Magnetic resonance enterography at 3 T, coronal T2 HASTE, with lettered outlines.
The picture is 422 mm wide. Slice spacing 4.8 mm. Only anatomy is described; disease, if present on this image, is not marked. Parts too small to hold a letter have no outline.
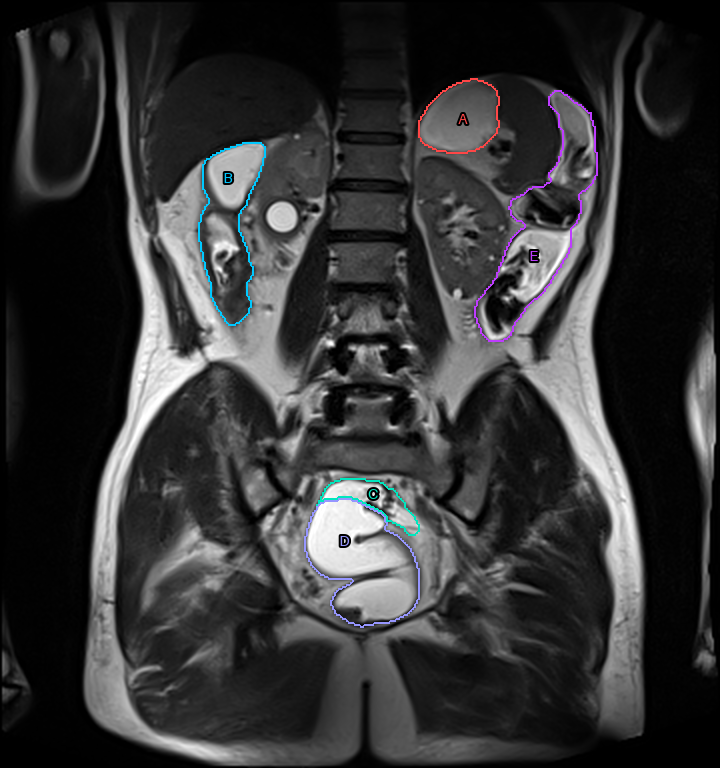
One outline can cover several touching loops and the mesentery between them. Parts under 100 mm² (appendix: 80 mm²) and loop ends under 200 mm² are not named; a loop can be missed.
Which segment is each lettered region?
A: stomach
B: ascending colon
C: sigmoid colon
D: rectum
E: descending colon